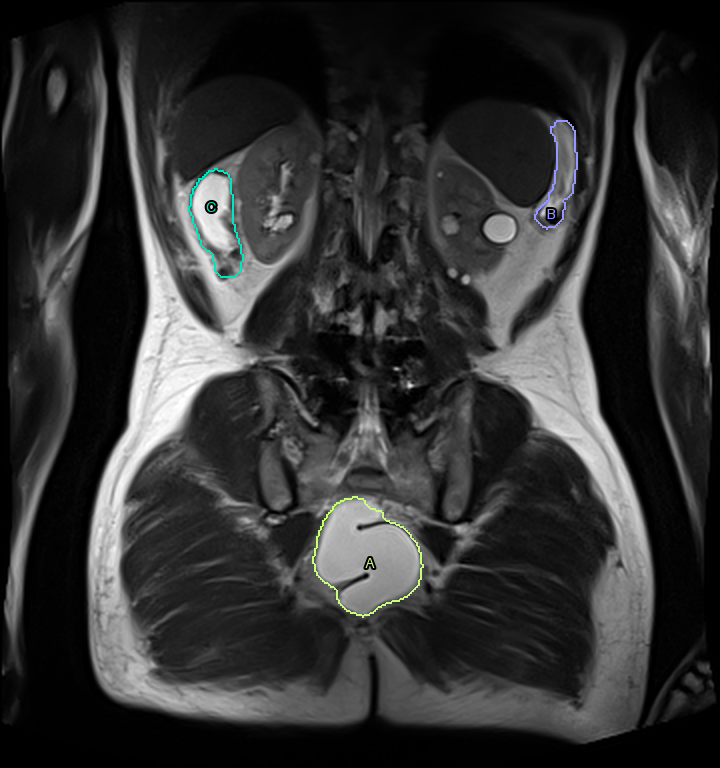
Magnetic resonance enterography at 3 T, coronal T2 HASTE, with regions outlined and lettered.
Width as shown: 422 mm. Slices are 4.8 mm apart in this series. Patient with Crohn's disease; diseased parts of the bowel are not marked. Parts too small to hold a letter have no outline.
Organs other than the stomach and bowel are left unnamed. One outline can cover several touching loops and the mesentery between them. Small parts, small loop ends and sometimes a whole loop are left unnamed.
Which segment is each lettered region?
A: rectum
B: descending colon
C: ascending colon